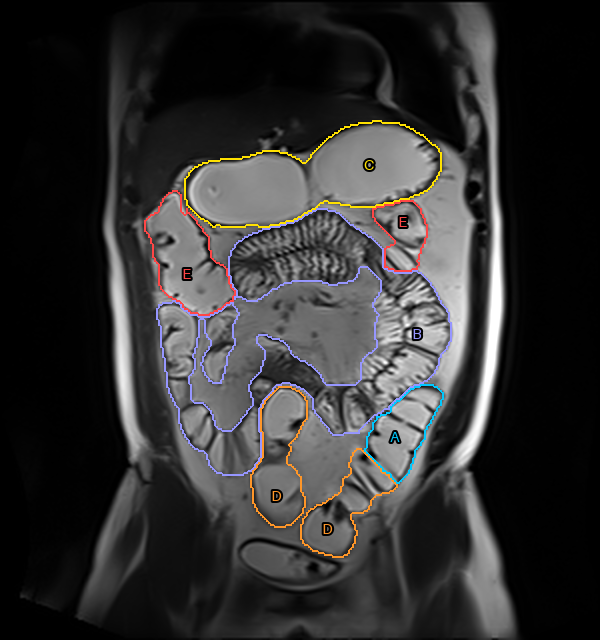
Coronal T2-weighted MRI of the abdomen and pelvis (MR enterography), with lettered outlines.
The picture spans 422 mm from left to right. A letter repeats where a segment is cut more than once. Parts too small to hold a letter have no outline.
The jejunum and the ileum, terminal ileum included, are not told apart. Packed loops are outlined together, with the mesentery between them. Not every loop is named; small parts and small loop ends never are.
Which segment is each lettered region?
A: descending colon
B: small intestine (jejunum and ileum)
C: stomach
D: sigmoid colon
E: transverse colon